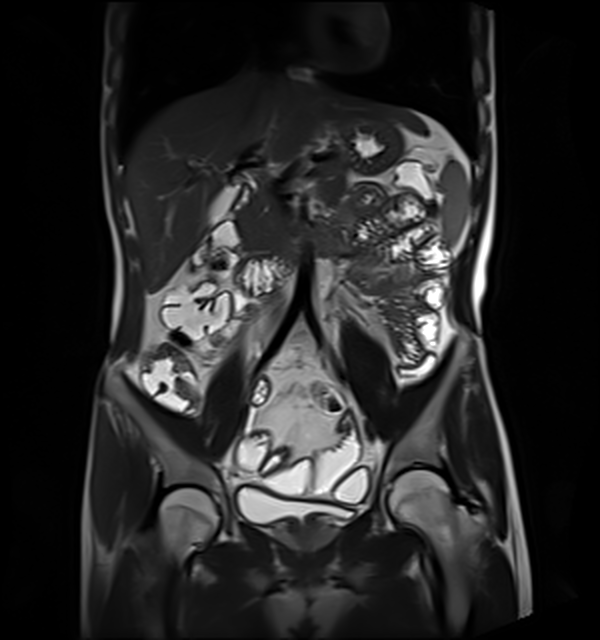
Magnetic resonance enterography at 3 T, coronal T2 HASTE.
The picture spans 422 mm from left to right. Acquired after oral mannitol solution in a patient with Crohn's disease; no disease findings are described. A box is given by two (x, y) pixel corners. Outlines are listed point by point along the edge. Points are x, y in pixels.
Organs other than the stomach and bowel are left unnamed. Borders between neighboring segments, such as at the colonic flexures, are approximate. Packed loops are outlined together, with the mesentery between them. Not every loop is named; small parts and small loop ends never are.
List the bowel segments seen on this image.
The slice passes through the stomach on the patient's left, the duodenum, the jejunum/ileum on both sides of the midline, the cecum on the patient's right, the ascending colon on the patient's right, the transverse colon on both sides of the midline, the descending colon on the patient's left and the sigmoid colon on the patient's left.
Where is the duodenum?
Box (232, 182)-(253, 211); box (232, 254)-(295, 297); box (312, 206)-(335, 241).
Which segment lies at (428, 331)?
Jejunum/ileum.
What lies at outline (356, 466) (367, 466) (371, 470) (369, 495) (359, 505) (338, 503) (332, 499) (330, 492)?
Sigmoid colon.
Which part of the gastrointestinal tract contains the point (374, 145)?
Stomach.
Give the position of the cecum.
Outline (160, 344) (165, 344) (171, 350) (171, 357) (175, 360) (175, 369) (179, 372) (177, 391) (189, 402) (185, 413) (176, 413) (173, 407) (158, 403) (144, 391) (138, 379) (142, 358) (155, 352).